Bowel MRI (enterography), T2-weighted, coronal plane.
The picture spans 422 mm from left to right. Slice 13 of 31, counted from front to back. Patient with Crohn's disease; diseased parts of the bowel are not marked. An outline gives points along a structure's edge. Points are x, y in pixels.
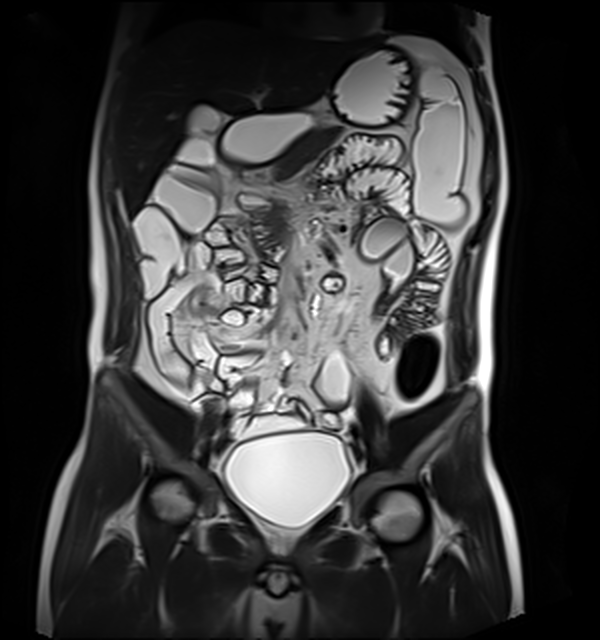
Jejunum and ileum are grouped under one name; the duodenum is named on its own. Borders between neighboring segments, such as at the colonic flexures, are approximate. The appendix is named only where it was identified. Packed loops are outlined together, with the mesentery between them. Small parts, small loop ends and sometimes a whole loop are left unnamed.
The stomach appears in 2 parts: outline 290,108 301,108 302,112 311,110 321,116 321,123 306,133 291,151 251,171 236,169 220,161 214,147 214,136 232,118 250,110 275,114; outline 374,44 389,44 407,50 415,58 419,72 419,91 411,113 389,129 362,129 342,123 334,115 330,103 330,86 334,80.
The small intestine lies in 3 separate regions: outline 234,188 248,196 273,196 285,202 293,237 281,260 281,281 277,284 281,307 275,316 277,325 272,325 259,339 252,335 251,329 238,331 207,323 205,327 216,350 259,348 263,352 263,365 257,372 263,378 258,402 267,400 278,389 278,364 282,354 289,354 289,389 283,395 297,396 309,406 315,418 311,425 304,425 295,417 262,415 252,419 241,433 230,437 224,404 217,397 210,397 207,409 213,415 192,411 181,395 172,393 162,383 162,376 156,371 148,349 144,322 150,302 176,278 185,278 192,271 192,248 196,240 220,217 224,206 232,205, not counting the area inside outline 184,304 191,306 191,313 195,318 189,332 189,349 193,354 189,359 182,355 172,333 174,312; outline 358,130 370,134 395,134 405,140 407,161 403,167 409,172 409,215 416,222 431,222 437,226 449,238 455,258 453,277 441,302 439,321 431,327 404,333 383,357 372,355 372,340 404,299 418,263 418,244 412,235 410,220 406,221 399,215 372,215 366,217 350,237 350,220 357,201 318,205 304,199 308,191 304,187 304,176 348,132; outline 324,408 341,412 339,417 343,420 343,425 337,431 326,431 320,425 318,414.
The cecum is seen at outline 138,256 145,256 163,264 175,274 175,281 162,289 149,303 144,303 140,289 140,274 136,267.
The ascending colon occupies outline 192,136 203,136 211,144 223,193 219,217 191,248 189,273 176,277 171,267 134,251 130,220 146,201 150,182 172,163 184,138.
Transverse colon: outline 424,58 451,72 463,90 463,101 444,99 420,103 418,92 424,79 420,62.
The descending colon lies at outline 444,100 461,100 467,104 469,132 469,155 461,184 469,200 469,219 453,233 444,233 431,221 416,221 410,207 412,164 408,155 408,138 416,129 420,104.
The sigmoid colon appears in 4 parts: outline 338,346 345,348 349,363 355,370 351,401 341,411 320,405 308,389 320,362; outline 334,266 347,274 349,285 337,295 328,295 318,285 318,278 324,272 333,272; outline 378,216 399,216 409,222 411,235 417,244 417,263 411,281 399,292 383,321 374,323 370,312 382,289 384,264 366,263 356,253 356,234 360,226; outline 416,332 437,332 443,353 433,385 417,401 406,403 394,395 392,370 402,344.